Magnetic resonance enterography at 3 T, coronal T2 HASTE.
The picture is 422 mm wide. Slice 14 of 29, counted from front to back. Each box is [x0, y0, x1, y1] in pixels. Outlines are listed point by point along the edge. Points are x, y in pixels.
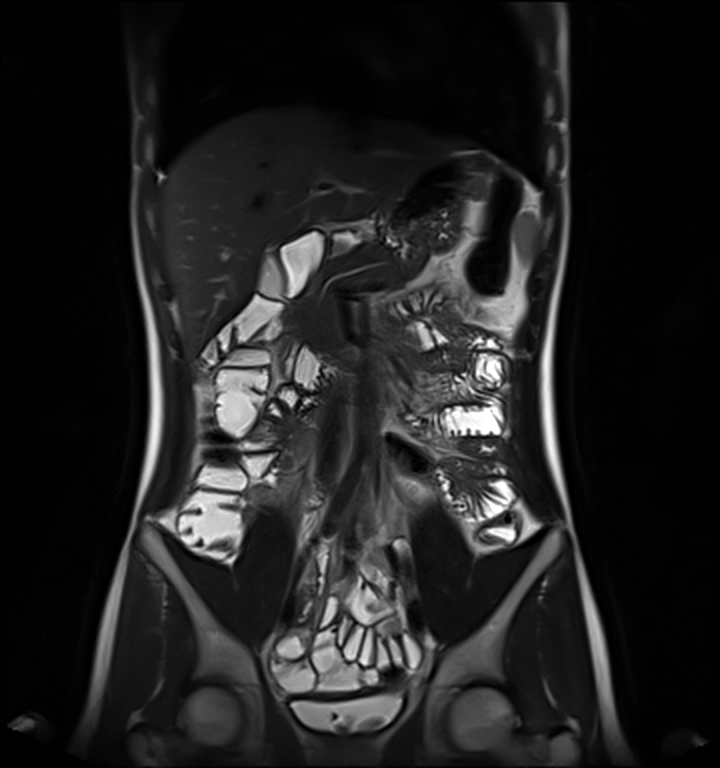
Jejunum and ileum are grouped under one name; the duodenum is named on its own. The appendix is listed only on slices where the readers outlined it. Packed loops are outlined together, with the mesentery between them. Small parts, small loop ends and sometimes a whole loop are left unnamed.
Stomach and bowel:
- Stomach: box [328, 228, 363, 257]; box [376, 158, 467, 273]
- Duodenum: outline 278,326 289,330 316,354 355,372 359,381 331,395 324,395 319,389 313,393 300,389 284,373 276,348 270,341; box [276, 228, 327, 301]
- Jejunum/ileum: outline 286,376 308,394 319,390 319,403 307,415 289,420 287,457 277,483 252,483 240,463 236,442 252,431 272,390; outline 316,492 323,494 323,505 315,520 315,541 327,542 331,548 327,585 340,598 348,591 360,564 369,562 387,570 390,564 386,546 398,536 409,542 411,553 399,577 405,590 407,627 423,646 421,665 413,673 392,671 379,685 353,693 286,693 272,677 268,667 272,646 294,625 300,607 298,586 313,582 316,575 310,550 300,539 302,506, not counting the area inside outline 320,598 323,600 323,603 321,604 321,611 319,612 319,615 317,616 317,619 315,620 315,623 314,623 314,614 316,613 316,600 319,600; outline 428,284 457,300 461,317 468,324 495,332 507,342 509,367 503,392 505,459 517,499 511,507 481,523 470,523 456,515 430,479 432,466 456,453 454,444 439,437 420,439 404,419 408,412 425,414 452,401 446,385 447,373 420,369 400,355 410,347 404,326 394,325 386,311 390,302
- Cecum: box [174, 516, 245, 561]
- Ascending colon: outline 210,396 215,404 215,425 235,440 239,463 249,476 249,485 243,492 243,517 178,515 178,504 200,463 202,418 208,413 204,404 210,403; outline 256,292 275,300 261,329 251,341 221,356 221,367 211,383 209,377 205,383 198,383 194,362 202,346
- Transverse colon: outline 276,300 285,306 279,318 281,325 263,344 271,352 269,397 249,433 241,439 232,439 216,425 216,404 210,395 210,384 222,367 222,356 252,341 268,319; box [460, 156, 487, 199]
- Descending colon: box [466, 170, 523, 297]
- Sigmoid colon: outline 386,432 393,432 406,442 425,446 431,456 429,469 423,473 408,473 390,455 388,442 380,437; outline 508,508 519,510 523,516 517,541 507,547 478,549 472,539 474,530 480,524 505,514